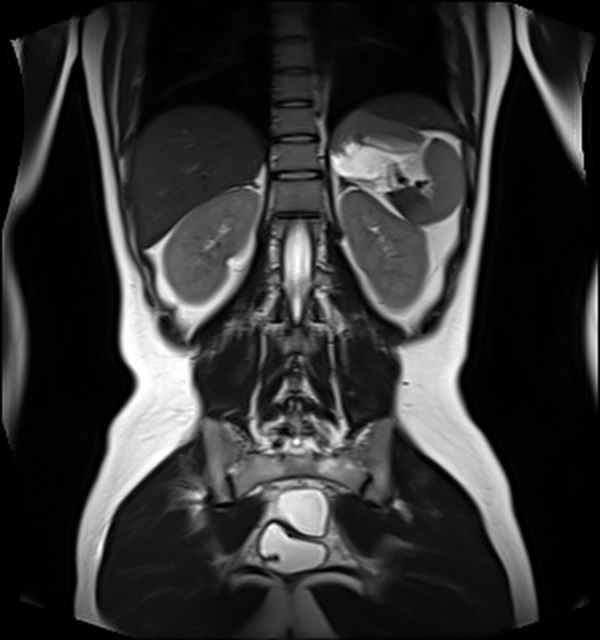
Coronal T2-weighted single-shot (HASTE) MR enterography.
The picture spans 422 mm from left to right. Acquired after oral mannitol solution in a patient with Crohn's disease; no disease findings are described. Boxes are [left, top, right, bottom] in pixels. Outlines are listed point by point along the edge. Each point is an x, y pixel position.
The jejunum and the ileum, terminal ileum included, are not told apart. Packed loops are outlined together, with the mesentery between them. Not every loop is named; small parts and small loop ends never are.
Seen on this image: the stomach to the left of the midline and the rectum.
{"stomach": "box [328, 136, 417, 181]", "rectum": "box [256, 486, 331, 575]"}